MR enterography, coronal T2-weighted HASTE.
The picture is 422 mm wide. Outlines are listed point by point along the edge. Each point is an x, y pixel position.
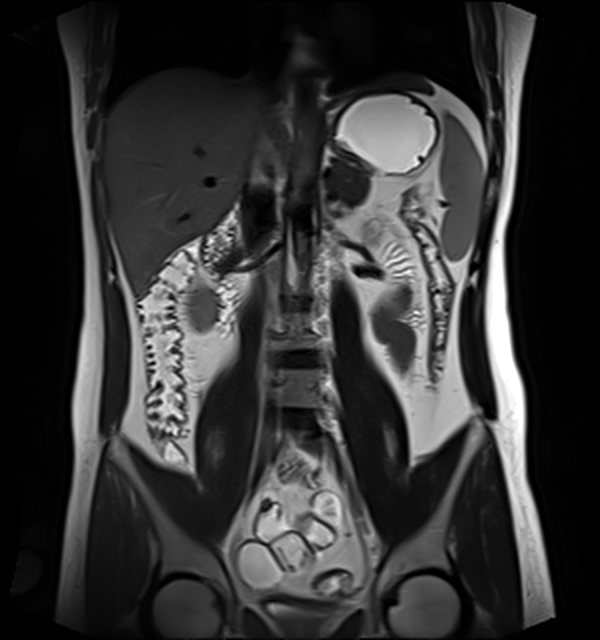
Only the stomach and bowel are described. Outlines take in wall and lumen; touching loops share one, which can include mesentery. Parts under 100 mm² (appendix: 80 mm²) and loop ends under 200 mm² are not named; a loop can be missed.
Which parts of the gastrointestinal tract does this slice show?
Seen on this image: the stomach on the left side, the duodenum on the right side, the small intestine (jejunum and ileum) on both sides, the cecum on the right side, the ascending colon on the right side, the descending colon on the left side and the sigmoid colon.
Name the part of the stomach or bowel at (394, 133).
Stomach.
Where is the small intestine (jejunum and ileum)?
Outline 286,458 299,458 308,466 317,468 319,487 331,490 341,498 343,523 337,530 333,545 324,549 307,569 299,573 288,571 281,583 256,589 248,585 238,571 234,554 240,544 254,537 252,524 260,502 264,498 277,500 291,524 298,514 310,509 308,500 316,491 301,481 282,483 278,479 278,466; outline 390,240 397,240 411,254 415,264 415,279 411,282 413,303 423,308 429,320 429,333 422,333 417,338 415,357 403,373 396,369 388,346 376,337 374,331 374,314 378,306 387,304 400,287 400,282 378,261 380,248.
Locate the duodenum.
Outline 236,202 239,204 237,237 231,251 219,264 219,271 222,274 237,274 243,297 237,312 235,331 231,337 224,339 220,337 216,325 216,296 210,285 210,278 200,263 202,242 206,237 202,234 215,226.
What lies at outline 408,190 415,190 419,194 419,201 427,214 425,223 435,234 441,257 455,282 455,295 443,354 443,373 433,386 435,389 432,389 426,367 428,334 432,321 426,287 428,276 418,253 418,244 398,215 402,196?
Descending colon.